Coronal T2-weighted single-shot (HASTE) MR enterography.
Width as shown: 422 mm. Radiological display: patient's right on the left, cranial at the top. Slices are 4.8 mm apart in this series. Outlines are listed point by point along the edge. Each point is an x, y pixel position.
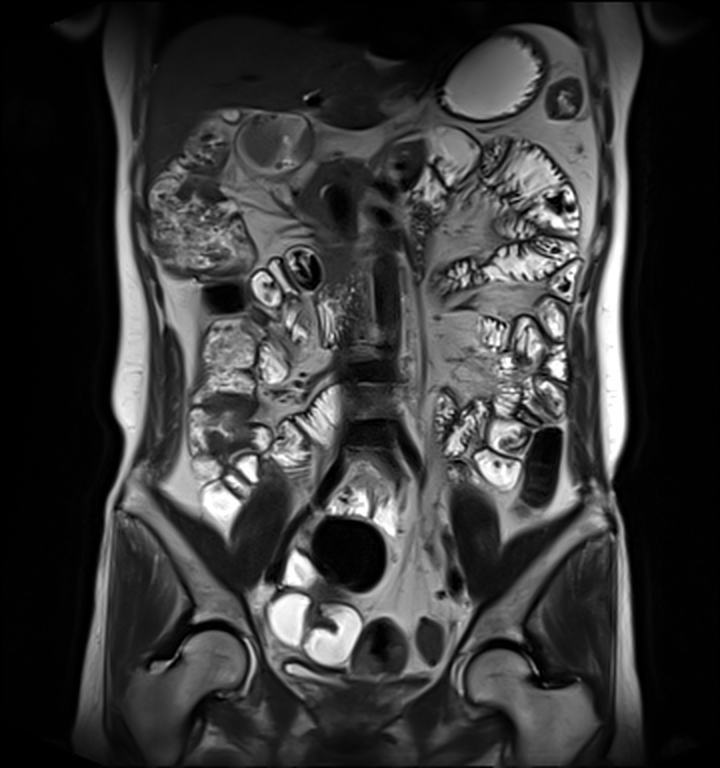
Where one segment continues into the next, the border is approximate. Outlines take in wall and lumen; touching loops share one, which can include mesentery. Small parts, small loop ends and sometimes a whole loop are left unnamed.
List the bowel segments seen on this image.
The slice passes through the stomach, the duodenum on both sides of the midline, the small bowel on both sides of the midline, the cecum on the patient's right, the ascending colon on the patient's right, the descending colon on the patient's left and the sigmoid colon.
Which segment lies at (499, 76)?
Stomach.
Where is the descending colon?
Outline (548, 426) (561, 430) (559, 455) (539, 467) (526, 465) (526, 452) (532, 436); outline (562, 76) (575, 76) (579, 80) (583, 101) (575, 117) (550, 119) (544, 98) (550, 84).
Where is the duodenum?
Outline (270, 110) (299, 112) (313, 128) (313, 155) (287, 175) (270, 175) (252, 167) (244, 161) (236, 143) (236, 132) (248, 118); outline (350, 280) (363, 284) (365, 309) (361, 317) (350, 319) (343, 326) (335, 345) (330, 347) (324, 343) (318, 323) (316, 292) (322, 286) (337, 290); outline (410, 200) (429, 206) (439, 216) (431, 222) (425, 275) (421, 279) (412, 275) (406, 255) (410, 241).
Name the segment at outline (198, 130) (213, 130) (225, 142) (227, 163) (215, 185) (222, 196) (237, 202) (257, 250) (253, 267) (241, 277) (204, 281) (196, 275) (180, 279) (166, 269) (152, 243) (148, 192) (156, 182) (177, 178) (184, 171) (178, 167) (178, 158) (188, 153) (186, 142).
Ascending colon.
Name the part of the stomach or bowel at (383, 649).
Sigmoid colon.